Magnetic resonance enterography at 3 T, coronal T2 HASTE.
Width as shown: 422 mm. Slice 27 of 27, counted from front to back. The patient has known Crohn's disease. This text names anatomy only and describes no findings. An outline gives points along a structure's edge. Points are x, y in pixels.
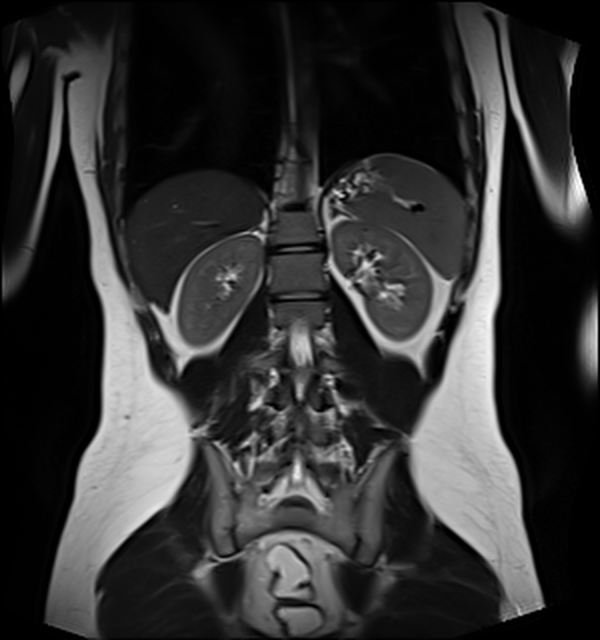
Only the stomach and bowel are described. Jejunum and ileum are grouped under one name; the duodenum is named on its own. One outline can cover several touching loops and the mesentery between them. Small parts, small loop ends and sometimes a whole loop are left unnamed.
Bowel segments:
- Stomach: outline 366,162 381,178 375,191 353,201 336,199 332,195 332,188 338,178
- Sigmoid colon: outline 278,542 291,544 301,555 287,563 268,565 264,559 266,550
- Rectum: outline 298,556 303,556 311,566 311,581 315,588 313,603 325,612 325,623 307,639 290,639 284,633 272,615 276,600 268,593 272,575 268,566 287,564